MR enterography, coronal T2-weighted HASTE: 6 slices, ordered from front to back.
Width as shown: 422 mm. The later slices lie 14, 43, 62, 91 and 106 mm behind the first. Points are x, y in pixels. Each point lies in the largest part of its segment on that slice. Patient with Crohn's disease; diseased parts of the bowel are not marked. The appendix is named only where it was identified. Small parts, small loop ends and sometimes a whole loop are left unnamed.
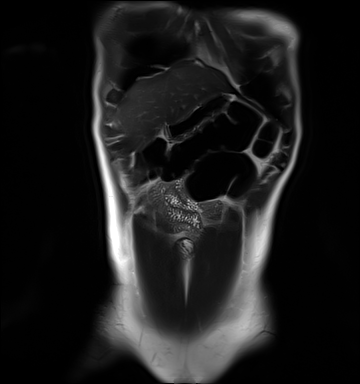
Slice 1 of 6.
Stomach (176, 131), small intestine (187, 243), transverse colon (234, 131), descending colon (264, 143), sigmoid colon (234, 174).
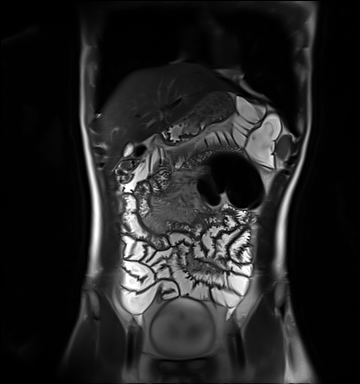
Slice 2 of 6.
Stomach (217, 107), small intestine (129, 265), ascending colon (139, 150), transverse colon (250, 116), descending colon (260, 148), sigmoid colon (240, 178).
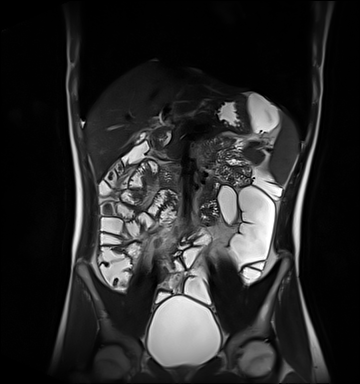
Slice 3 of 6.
Stomach (232, 113), duodenum (167, 137), small intestine (188, 264), cecum (115, 268), ascending colon (111, 227), descending colon (264, 116), sigmoid colon (252, 243).
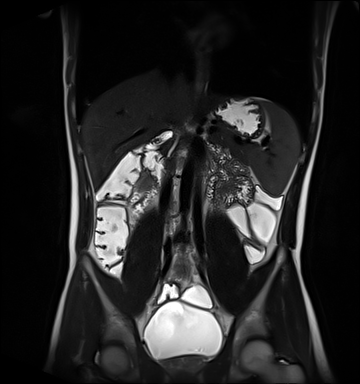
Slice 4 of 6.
Stomach (245, 115), duodenum (153, 160), small intestine (244, 190), cecum (114, 267), ascending colon (111, 232), descending colon (254, 255), sigmoid colon (258, 222).
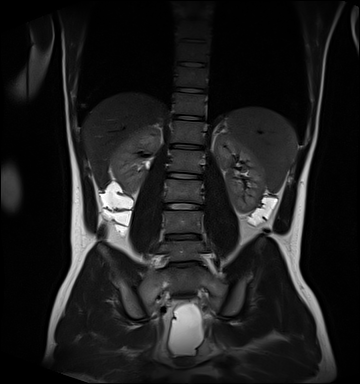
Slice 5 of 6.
Ascending colon (117, 206), descending colon (262, 213), sigmoid colon (190, 306), rectum (187, 333).
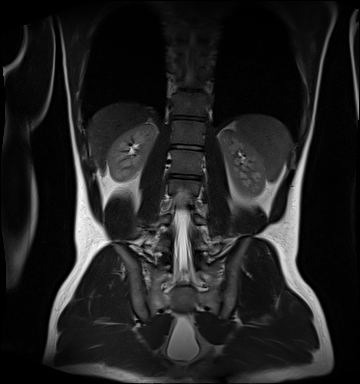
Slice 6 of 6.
Rectum (183, 345).
Course from stomach to rectum: stomach (slices 1, 2, 3 and 4); duodenum (slices 3 and 4); small intestine (slices 1, 2, 3 and 4); cecum (slices 3 and 4); ascending colon (slices 2, 3, 4 and 5); transverse colon (slices 1 and 2); descending colon (slices 1, 2, 3, 4 and 5); sigmoid colon (slices 1, 2, 3, 4 and 5); rectum (slices 5 and 6).